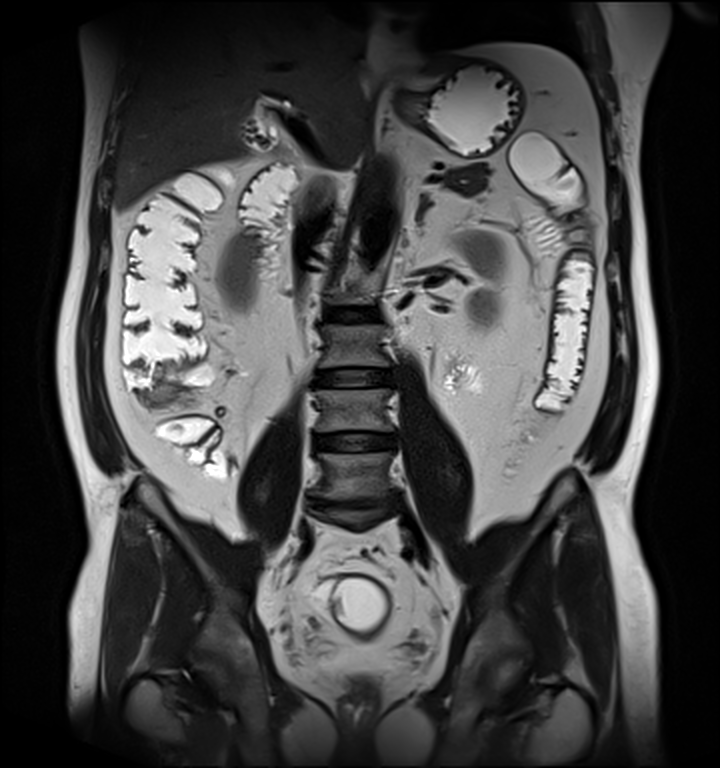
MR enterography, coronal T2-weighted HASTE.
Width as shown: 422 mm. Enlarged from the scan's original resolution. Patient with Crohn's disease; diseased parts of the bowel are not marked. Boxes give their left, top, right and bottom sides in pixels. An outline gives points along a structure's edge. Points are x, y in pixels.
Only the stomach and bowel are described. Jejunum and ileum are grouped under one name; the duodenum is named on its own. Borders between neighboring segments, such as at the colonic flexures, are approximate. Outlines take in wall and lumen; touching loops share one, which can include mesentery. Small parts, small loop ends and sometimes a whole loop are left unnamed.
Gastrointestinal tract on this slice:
- Stomach: box left=406, top=58, right=525, bottom=157
- Duodenum: outline (278, 160) (293, 162) (303, 183) (285, 212) (283, 237) (287, 253) (281, 277) (266, 281) (258, 277) (256, 269) (264, 244) (236, 221) (236, 198) (256, 170)
- Jejunum/ileum: outline (188, 360) (213, 364) (217, 368) (217, 377) (207, 387) (173, 381) (160, 383) (156, 379) (154, 368) (158, 364) (185, 364); box left=154, top=412, right=225, bottom=481; box left=440, top=350, right=485, bottom=393; box left=524, top=216, right=563, bottom=251
- Appendix: box left=224, top=448, right=239, bottom=477
- Cecum: outline (122, 366) (153, 368) (155, 379) (160, 384) (169, 382) (180, 392) (187, 390) (191, 403) (180, 405) (176, 399) (169, 409) (148, 411) (147, 407) (140, 405) (132, 390) (122, 383)
- Ascending colon: box left=118, top=166, right=237, bottom=367
- Descending colon: outline (524, 128) (539, 130) (555, 140) (585, 176) (585, 213) (593, 224) (599, 260) (587, 365) (567, 411) (561, 415) (534, 411) (532, 396) (546, 367) (548, 324) (554, 309) (554, 270) (568, 253) (568, 246) (564, 243) (564, 230) (516, 181) (506, 159) (506, 144) (514, 136) (521, 136)
- Sigmoid colon: box left=312, top=572, right=391, bottom=643
- Rectum: box left=336, top=674, right=381, bottom=735